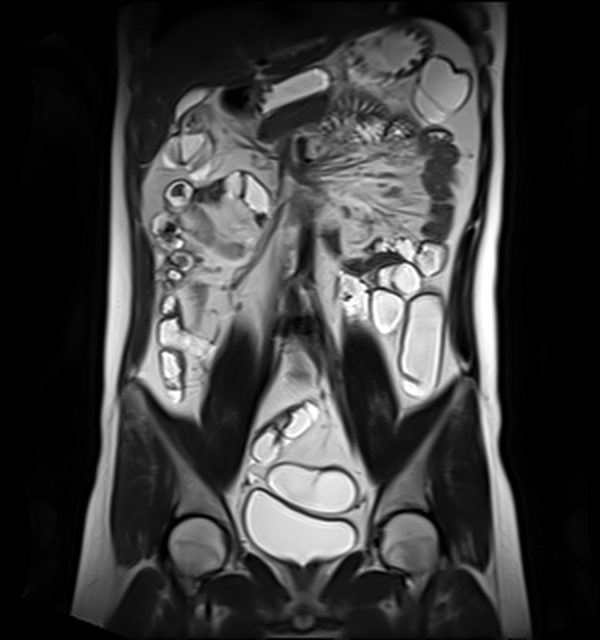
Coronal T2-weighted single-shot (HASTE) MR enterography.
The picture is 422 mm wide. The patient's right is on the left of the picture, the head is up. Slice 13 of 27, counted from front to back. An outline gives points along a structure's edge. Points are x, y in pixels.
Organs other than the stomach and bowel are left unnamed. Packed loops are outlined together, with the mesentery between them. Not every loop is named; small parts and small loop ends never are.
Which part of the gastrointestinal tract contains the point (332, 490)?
Sigmoid colon.
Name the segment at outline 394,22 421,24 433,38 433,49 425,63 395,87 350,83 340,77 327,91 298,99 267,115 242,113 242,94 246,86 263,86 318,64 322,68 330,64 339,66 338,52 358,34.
Stomach.
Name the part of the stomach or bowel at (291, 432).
Small bowel.
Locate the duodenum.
Outline 230,86 245,86 241,94 241,113 228,111 220,101 222,90.
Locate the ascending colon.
Outline 156,246 166,252 185,248 199,261 183,275 165,269 156,271.
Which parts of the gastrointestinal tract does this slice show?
Seen on this image: the stomach on both sides, the duodenum on the right side, the small bowel on both sides, the ascending colon on the right side, the transverse colon on both sides, the descending colon on the left side and the sigmoid colon.